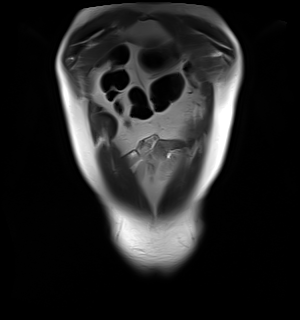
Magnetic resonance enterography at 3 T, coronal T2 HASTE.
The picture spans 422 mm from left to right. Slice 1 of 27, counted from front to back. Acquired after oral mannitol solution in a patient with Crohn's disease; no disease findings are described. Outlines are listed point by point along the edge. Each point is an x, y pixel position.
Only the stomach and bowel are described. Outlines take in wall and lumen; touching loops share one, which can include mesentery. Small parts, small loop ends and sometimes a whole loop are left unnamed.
The stomach lies at outline (173, 40) (178, 42) (181, 53) (179, 60) (173, 67) (162, 72) (156, 72) (145, 70) (140, 66) (138, 62) (138, 53) (141, 49) (157, 50) (162, 45).
The jejunum/ileum occupies outline (153, 134) (157, 135) (159, 140) (181, 140) (185, 143) (185, 145) (183, 147) (171, 149) (169, 151) (171, 153) (171, 155) (169, 157) (157, 155) (152, 147) (131, 164) (128, 164) (123, 157) (123, 155) (137, 147) (141, 140).
Transverse colon, 4 separate parts: outline (116, 45) (123, 45) (129, 49) (129, 60) (125, 64) (116, 66) (113, 69) (126, 71) (129, 76) (129, 82) (127, 86) (121, 91) (120, 94) (118, 94) (111, 101) (108, 101) (104, 97) (105, 93) (100, 89) (99, 80) (104, 72) (109, 70) (111, 63) (107, 61) (100, 66) (94, 67) (96, 63) (100, 62) (104, 58) (105, 53); outline (116, 99) (119, 100) (123, 108) (121, 113) (119, 113) (114, 108) (113, 103); outline (174, 72) (180, 73) (184, 79) (184, 88) (180, 97) (172, 102) (165, 110) (161, 112) (154, 112) (152, 116) (147, 119) (142, 120) (131, 117) (129, 115) (131, 104) (127, 96) (128, 90) (133, 86) (138, 86) (148, 97) (149, 86) (154, 80); outline (188, 61) (191, 62) (193, 66) (191, 80) (193, 82) (194, 86) (191, 84) (182, 69) (183, 65).